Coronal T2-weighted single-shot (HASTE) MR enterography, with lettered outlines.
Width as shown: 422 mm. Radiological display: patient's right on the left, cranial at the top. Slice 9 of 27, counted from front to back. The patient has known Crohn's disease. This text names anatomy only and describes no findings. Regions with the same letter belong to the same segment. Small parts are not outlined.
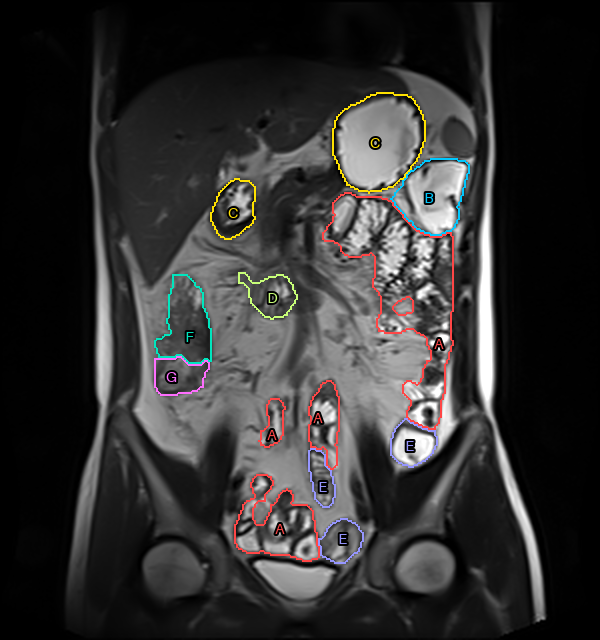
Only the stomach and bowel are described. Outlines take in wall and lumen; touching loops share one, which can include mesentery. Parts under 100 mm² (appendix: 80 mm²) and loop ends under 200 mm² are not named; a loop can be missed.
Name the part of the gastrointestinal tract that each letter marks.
A: jejunum/ileum
B: transverse colon
C: stomach
D: duodenum
E: sigmoid colon
F: ascending colon
G: cecum